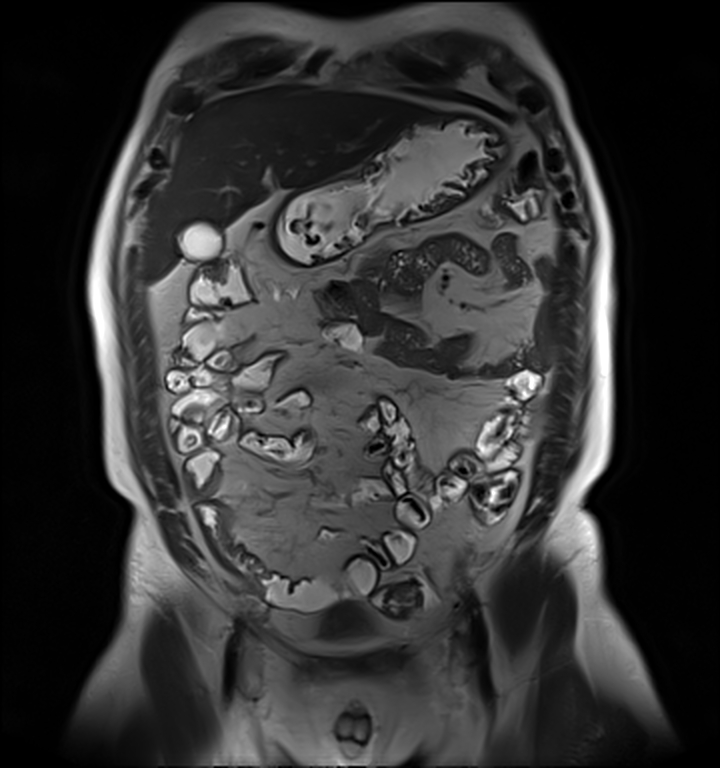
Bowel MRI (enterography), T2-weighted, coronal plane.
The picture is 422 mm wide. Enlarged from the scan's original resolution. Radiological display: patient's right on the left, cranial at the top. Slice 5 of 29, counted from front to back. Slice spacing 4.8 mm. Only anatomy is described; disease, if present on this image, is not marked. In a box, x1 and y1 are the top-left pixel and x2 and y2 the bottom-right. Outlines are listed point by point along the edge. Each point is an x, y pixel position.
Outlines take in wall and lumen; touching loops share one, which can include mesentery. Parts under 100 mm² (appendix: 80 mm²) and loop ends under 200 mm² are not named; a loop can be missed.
This slice shows the stomach on both sides, the small intestine on both sides, the transverse colon on both sides and the sigmoid colon.
The stomach is seen at outline 462,112 475,112 497,122 509,142 507,163 467,203 417,223 382,231 339,259 315,269 294,267 272,255 270,222 284,198 314,184 359,172 374,152 416,120 441,122.
Small intestine: outline 504,230 517,236 517,249 531,268 529,281 521,289 502,293 504,272 493,263 489,273 472,275 448,259 436,263 421,284 419,309 409,319 429,334 428,344 450,334 475,338 475,347 461,356 462,366 503,360 516,346 525,348 530,343 532,316 540,297 534,254 543,252 551,260 559,327 551,361 543,372 543,387 529,408 531,421 517,461 472,475 465,493 453,503 440,505 433,512 429,527 415,534 415,553 403,563 381,570 379,585 371,597 363,601 344,599 321,613 266,603 259,591 216,565 192,519 192,500 182,467 184,458 168,437 170,398 164,378 172,367 172,350 179,348 182,341 180,320 188,311 186,306 190,310 222,312 255,308 255,337 231,350 239,363 253,362 272,348 285,348 291,355 273,372 273,379 263,392 265,399 277,400 300,384 309,386 311,405 293,417 265,411 242,411 241,417 246,428 274,434 285,434 298,422 309,424 317,438 313,461 297,467 278,465 269,459 252,457 231,439 214,439 207,445 221,454 219,485 209,497 217,498 231,514 237,541 261,556 270,568 283,570 294,580 315,576 335,590 342,585 346,558 364,553 358,538 398,529 389,501 360,501 349,509 318,509 308,499 310,494 320,492 357,492 360,478 378,475 380,464 362,455 362,446 374,432 362,431 358,425 360,414 374,398 380,394 393,398 405,412 429,463 437,464 436,470 458,450 473,452 482,422 495,416 506,402 500,395 503,379 492,381 472,375 448,381 443,375 400,369 376,357 372,346 382,339 381,335 374,335 361,353 348,351 341,343 322,341 310,284 328,274 347,272 386,248 413,250 434,232 473,238 489,248 494,236.
The transverse colon appears in 2 parts: box x1=186 y1=256 x2=257 y2=311; outline 530,148 539,152 539,169 545,182 541,221 533,225 506,221 499,229 486,229 478,221 480,200 502,189 506,174.
Sigmoid colon, 2 separate parts: box x1=366 y1=576 x2=439 y2=625; box x1=466 y1=466 x2=523 y2=529.